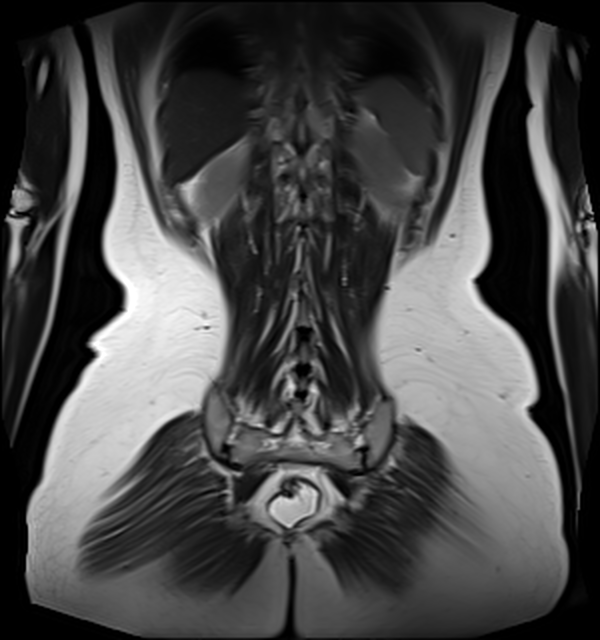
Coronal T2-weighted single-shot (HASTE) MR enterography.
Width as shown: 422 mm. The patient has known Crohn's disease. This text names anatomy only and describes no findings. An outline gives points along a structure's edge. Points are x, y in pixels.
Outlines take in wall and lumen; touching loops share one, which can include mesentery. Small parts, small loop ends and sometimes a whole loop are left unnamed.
Seen on this image: the rectum.
The rectum is seen at outline 286,476 303,476 321,492 319,513 306,517 295,527 282,527 272,521 266,507 268,498 282,491 280,482.